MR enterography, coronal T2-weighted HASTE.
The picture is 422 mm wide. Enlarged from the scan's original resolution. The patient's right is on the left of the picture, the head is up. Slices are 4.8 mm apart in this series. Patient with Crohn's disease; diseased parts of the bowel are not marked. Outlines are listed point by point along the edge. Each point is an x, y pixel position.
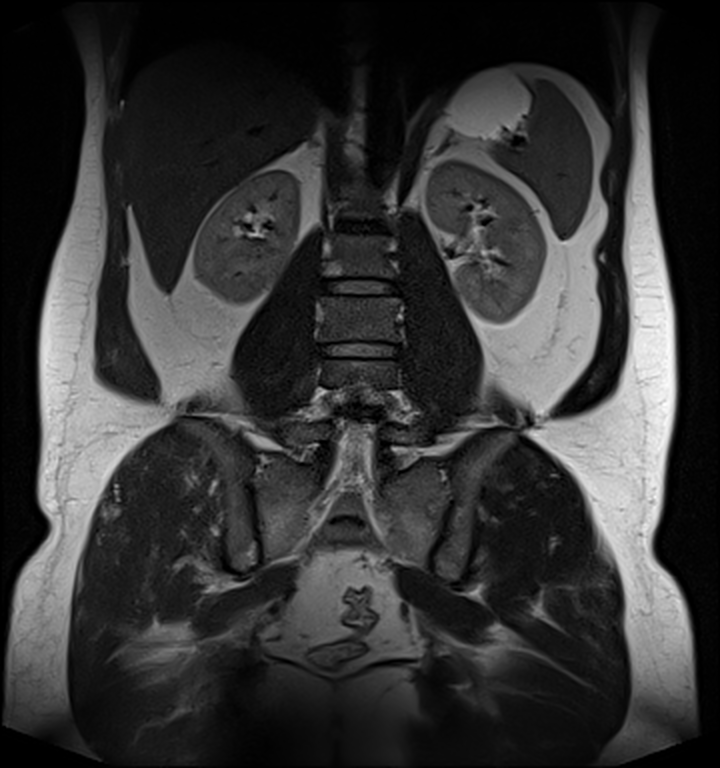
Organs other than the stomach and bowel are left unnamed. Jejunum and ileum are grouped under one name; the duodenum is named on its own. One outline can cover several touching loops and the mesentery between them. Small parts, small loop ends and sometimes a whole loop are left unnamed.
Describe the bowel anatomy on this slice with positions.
This slice shows the stomach to the left of the midline and the rectum.
The stomach is seen at outline 492,66 511,68 533,92 533,109 525,125 509,139 495,143 472,141 440,125 438,116 454,88 466,76.
Rectum: outline 348,588 371,594 369,605 379,614 379,621 367,635 359,636 369,646 365,655 350,661 339,671 322,671 306,661 304,654 308,648 360,635 355,629 340,623 340,616 348,609 342,601 342,594.